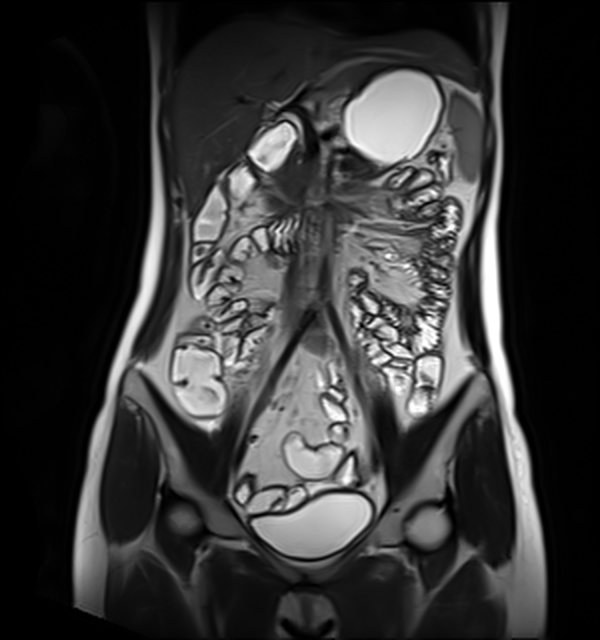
Magnetic resonance enterography at 3 T, coronal T2 HASTE.
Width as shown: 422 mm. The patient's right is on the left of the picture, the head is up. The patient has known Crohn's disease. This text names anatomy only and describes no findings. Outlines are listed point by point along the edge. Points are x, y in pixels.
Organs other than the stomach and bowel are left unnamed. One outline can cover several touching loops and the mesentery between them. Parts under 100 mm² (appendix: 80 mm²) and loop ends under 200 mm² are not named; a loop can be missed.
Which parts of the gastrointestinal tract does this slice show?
This slice shows the stomach on both sides of the midline, the duodenum, the small intestine on both sides of the midline, the ascending colon on the patient's right, the transverse colon on the patient's right, the descending colon on the patient's left and the sigmoid colon.
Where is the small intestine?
Outline 260,224 267,224 273,247 285,256 285,265 272,267 265,255 250,257 243,264 245,275 235,297 247,298 252,310 271,306 273,329 257,348 257,365 249,371 234,371 231,367 224,367 222,356 214,349 214,322 208,317 206,306 196,300 210,291 222,256 234,240; outline 328,362 337,364 337,371 347,392 347,409 351,422 349,437 345,442 347,455 341,465 333,470 333,483 328,483 295,509 250,513 238,505 232,495 236,482 244,474 249,472 255,476 256,490 270,484 293,486 302,483 288,469 282,457 282,440 288,432 299,432 310,446 326,441 330,420 320,407 318,398 324,388 318,385 318,378 326,377; outline 404,166 435,172 435,179 443,186 441,195 459,200 463,219 453,248 453,269 449,278 451,297 441,328 441,345 420,353 413,360 411,387 396,395 380,385 364,350 356,343 348,309 350,288 346,276 352,268 363,268 369,280 367,287 372,292 408,308 413,308 422,297 422,292 412,285 410,276 382,257 386,246 395,246 402,254 415,254 420,249 420,240 402,233 402,224 390,215 388,198 392,192 382,185 388,174.
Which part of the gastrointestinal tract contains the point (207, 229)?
Transverse colon.
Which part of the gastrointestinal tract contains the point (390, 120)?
Stomach.